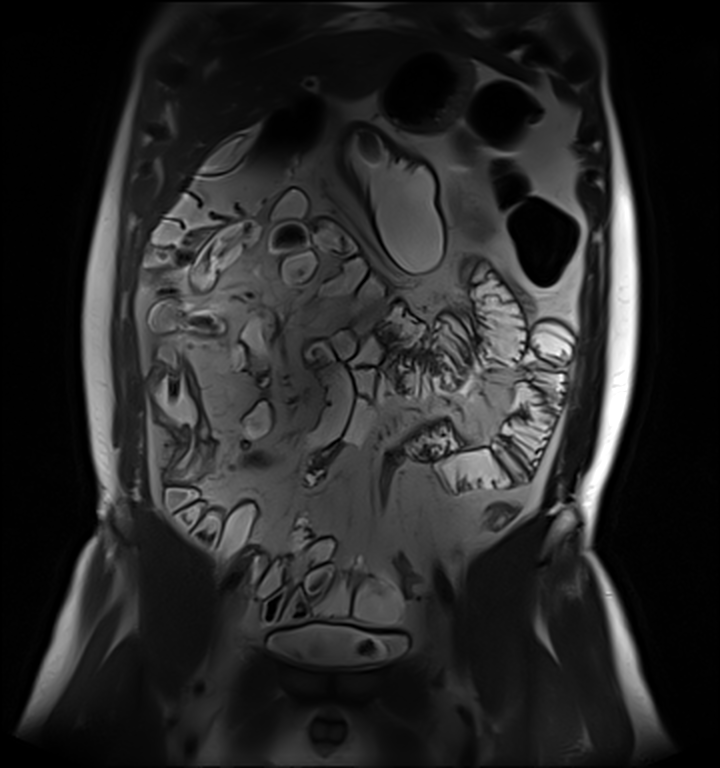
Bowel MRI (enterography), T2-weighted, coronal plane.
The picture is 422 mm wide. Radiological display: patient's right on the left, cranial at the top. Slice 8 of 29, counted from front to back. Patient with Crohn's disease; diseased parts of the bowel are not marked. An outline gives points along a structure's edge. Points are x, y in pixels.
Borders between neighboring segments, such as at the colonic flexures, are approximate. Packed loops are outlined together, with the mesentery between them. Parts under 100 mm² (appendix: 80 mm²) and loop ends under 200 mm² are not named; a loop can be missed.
Stomach, 2 separate parts: outline 354,120 383,128 398,144 435,168 441,211 447,224 447,247 433,271 408,275 384,255 360,198 336,171 336,136 342,126; outline 428,46 441,48 465,62 473,72 473,83 459,115 445,131 435,135 396,131 380,113 378,96 392,70 406,56.
Small intestine, 3 separate parts: outline 288,188 297,188 307,196 308,218 329,216 345,226 357,238 371,267 387,280 391,293 401,296 412,312 428,322 440,310 470,309 458,266 462,258 477,254 531,296 535,306 532,320 555,316 575,330 577,345 571,364 569,401 529,483 501,491 466,491 456,495 442,485 431,465 408,457 389,480 385,505 378,507 374,501 384,452 397,446 420,424 445,416 470,446 485,446 496,437 510,411 512,386 522,375 515,369 498,369 474,375 465,393 432,395 419,401 397,393 382,395 383,407 365,441 359,445 344,443 327,466 325,477 313,487 306,485 302,479 302,466 310,451 306,436 324,413 324,398 318,374 304,365 300,350 310,338 349,326 362,313 362,302 349,295 320,295 322,278 338,263 333,257 323,258 319,275 309,283 295,287 282,283 276,273 276,260 266,251 263,239 246,249 221,274 211,291 189,296 194,304 207,306 227,318 229,331 221,340 224,344 236,337 242,325 246,311 242,298 246,296 271,308 281,322 265,358 271,374 265,395 275,408 275,423 265,437 251,444 251,449 263,452 269,463 263,467 244,463 240,418 260,395 254,380 245,373 230,371 215,343 188,343 181,337 168,337 165,345 156,345 140,314 154,299 154,272 150,270 171,268 174,262 193,262 216,232 234,222 251,220 267,226 274,202; outline 206,414 217,438 217,451 211,469 197,484 203,497 220,506 253,498 261,513 253,526 251,541 272,554 288,549 294,518 305,516 314,532 331,534 337,540 335,563 340,568 349,568 359,556 368,572 397,580 405,600 397,621 370,627 353,619 310,619 275,625 260,619 258,602 242,570 220,561 201,541 180,531 160,501 158,476 172,463 172,444 162,430 199,424, excluding the area inside outline 296,554 305,556 307,560 307,567 299,579 294,579 290,571; outline 462,214 485,220 491,226 489,235 481,239 472,235 468,226 460,221.
The ascending colon appears in 2 parts: outline 192,178 201,180 212,192 233,200 251,213 248,211 239,221 216,231 189,263 174,261 171,267 159,269 144,265 144,248 152,239 154,228 176,205; outline 156,346 165,346 168,358 179,354 191,364 201,390 203,421 169,429 156,427 144,389.
The transverse colon lies in 2 separate regions: outline 304,92 325,100 329,119 321,139 295,160 271,201 252,213 233,199 212,191 196,177 231,170 264,120; outline 496,78 517,82 529,90 543,104 545,115 515,151 480,147 479,159 470,165 462,161 456,138 466,129 466,108 474,92.
The descending colon occupies outline 502,162 515,162 531,180 534,194 563,208 579,222 579,245 559,281 549,287 532,283 518,263 506,231 508,212 498,207 492,189 496,168.
The sigmoid colon lies in 2 separate regions: outline 398,552 407,556 413,571 421,578 421,583 413,590 413,599 409,601 402,597 398,574 392,563; outline 492,502 519,504 521,513 503,529 490,531 482,525 482,518 486,506.